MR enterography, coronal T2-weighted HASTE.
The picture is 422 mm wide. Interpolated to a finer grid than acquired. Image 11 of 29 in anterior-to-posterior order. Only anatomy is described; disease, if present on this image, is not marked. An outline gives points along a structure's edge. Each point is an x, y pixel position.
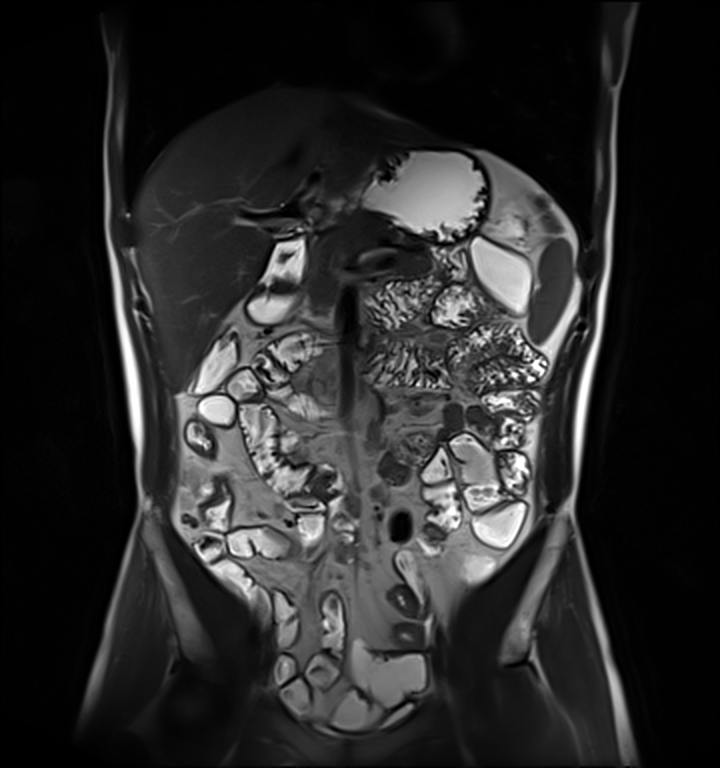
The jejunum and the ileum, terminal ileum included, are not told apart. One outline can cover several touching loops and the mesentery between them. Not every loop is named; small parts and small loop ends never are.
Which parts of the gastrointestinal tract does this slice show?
This slice shows the stomach on both sides of the midline, the duodenum, the small intestine on both sides of the midline, the transverse colon to the right of the midline, the descending colon to the left of the midline and the sigmoid colon to the left of the midline.
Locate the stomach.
Outline 260,274 268,282 301,282 301,305 287,323 258,327 246,319 244,302 254,291; outline 426,146 467,150 483,162 491,178 493,199 487,221 475,235 455,245 428,243 396,229 385,217 358,207 362,188 384,156.
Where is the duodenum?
Outline 298,232 309,236 309,259 303,281 264,279 262,270 270,246 278,238; outline 302,368 329,372 335,380 335,397 324,399 296,387 294,378.
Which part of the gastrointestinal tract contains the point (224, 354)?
Transverse colon.
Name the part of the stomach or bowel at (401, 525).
Small intestine.